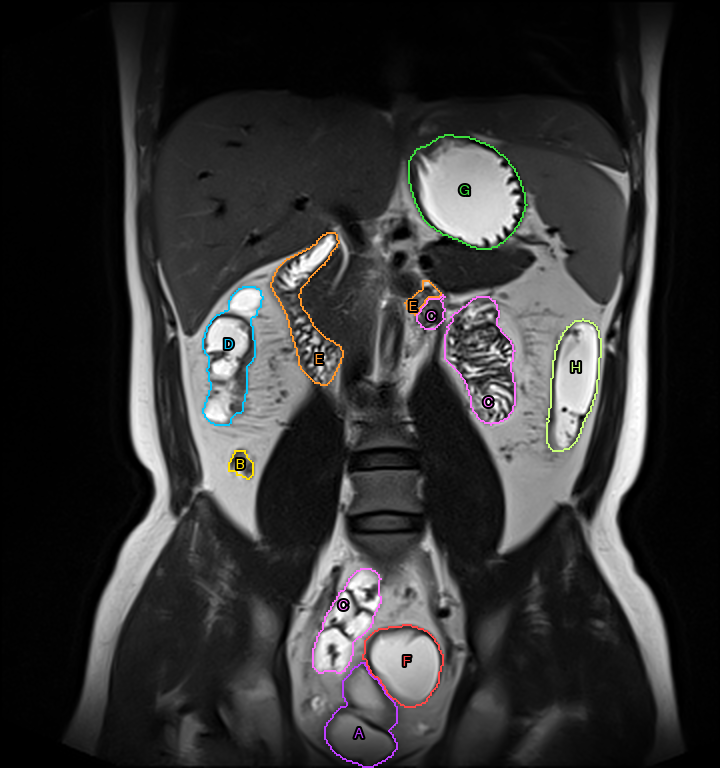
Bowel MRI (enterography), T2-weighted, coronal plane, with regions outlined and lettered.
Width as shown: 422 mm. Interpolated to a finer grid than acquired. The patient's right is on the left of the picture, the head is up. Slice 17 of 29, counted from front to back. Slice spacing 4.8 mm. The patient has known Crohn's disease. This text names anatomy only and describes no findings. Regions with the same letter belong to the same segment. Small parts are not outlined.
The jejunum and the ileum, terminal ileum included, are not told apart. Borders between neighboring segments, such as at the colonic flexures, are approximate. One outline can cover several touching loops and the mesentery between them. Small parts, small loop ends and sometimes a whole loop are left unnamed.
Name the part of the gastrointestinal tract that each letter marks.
A: rectum
B: appendix
C: small intestine (jejunum and ileum)
D: ascending colon
E: duodenum
F: sigmoid colon
G: stomach
H: descending colon